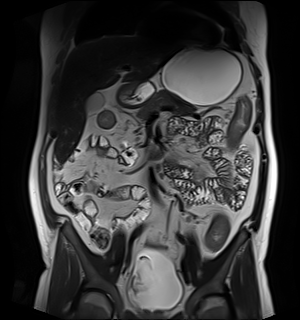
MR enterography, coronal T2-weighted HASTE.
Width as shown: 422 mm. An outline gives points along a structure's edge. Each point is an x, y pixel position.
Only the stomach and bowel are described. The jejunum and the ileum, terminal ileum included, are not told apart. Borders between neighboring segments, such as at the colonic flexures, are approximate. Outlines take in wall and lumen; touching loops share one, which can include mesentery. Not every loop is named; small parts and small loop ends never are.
The slice passes through the stomach on both sides of the midline, the duodenum on both sides of the midline, the small intestine (jejunum and ileum) on both sides of the midline, the ascending colon on the patient's right, the descending colon on the patient's left and the sigmoid colon.
Bowel segments:
- Stomach: outline (138, 80) (150, 81) (154, 84) (156, 89) (155, 92) (141, 104) (141, 101) (138, 98) (133, 98) (131, 96) (136, 88) (136, 83) (134, 81); outline (193, 47) (223, 48) (236, 55) (241, 62) (243, 69) (242, 79) (236, 90) (223, 102) (212, 106) (193, 105) (168, 91) (162, 85) (160, 72) (164, 64) (178, 52)
- Duodenum: outline (129, 81) (133, 81) (135, 83) (135, 88) (130, 96) (140, 101) (140, 104) (136, 108) (121, 107) (116, 101) (117, 89) (121, 84) (126, 84); outline (173, 116) (178, 116) (186, 119) (186, 123) (183, 126) (176, 129) (178, 133) (173, 137) (173, 140) (163, 157) (159, 160) (150, 160) (149, 157) (151, 154) (153, 152) (159, 151) (162, 148) (167, 134) (166, 126) (168, 119)
- Small intestine (jejunum and ileum): outline (54, 154) (56, 161) (60, 164) (61, 168) (62, 177) (59, 179) (61, 183) (69, 183) (81, 177) (85, 172) (87, 172) (96, 185) (105, 185) (110, 190) (123, 185) (142, 186) (150, 201) (150, 213) (143, 221) (134, 226) (115, 229) (110, 233) (107, 246) (104, 249) (99, 248) (91, 240) (88, 233) (81, 228) (74, 216) (66, 210) (56, 198) (53, 188), excluding the area inside outline (87, 192) (91, 192) (99, 198) (105, 197) (114, 201) (131, 199) (136, 201) (137, 205) (125, 216) (113, 216) (110, 221) (110, 228) (108, 229) (98, 224) (97, 215) (99, 209) (96, 202) (90, 196) (86, 196) (81, 204) (81, 207) (75, 203) (74, 199) (76, 197) (82, 196); outline (90, 134) (104, 136) (108, 140) (109, 144) (119, 151) (121, 150) (121, 142) (126, 140) (132, 146) (135, 147) (138, 152) (138, 157) (133, 165) (126, 166) (118, 163) (116, 159) (98, 155) (95, 148) (89, 148) (74, 161) (69, 161) (68, 158) (80, 138); outline (211, 115) (221, 117) (224, 122) (222, 127) (224, 139) (217, 145) (224, 150) (222, 156) (232, 163) (239, 147) (244, 145) (253, 161) (252, 172) (244, 205) (238, 211) (234, 211) (228, 205) (224, 205) (216, 201) (213, 204) (204, 203) (196, 205) (193, 204) (188, 207) (183, 206) (181, 194) (172, 187) (170, 184) (171, 180) (164, 172) (164, 162) (169, 162) (190, 168) (194, 174) (194, 180) (197, 182) (207, 177) (216, 176) (216, 173) (209, 161) (202, 156) (203, 152) (208, 146) (199, 148) (196, 145) (193, 137) (180, 134) (177, 131) (178, 128) (181, 128) (187, 123) (187, 120) (201, 120)
- Ascending colon: outline (103, 110) (110, 111) (116, 119) (116, 122) (111, 129) (103, 129) (97, 123) (97, 114)
- Descending colon: outline (216, 213) (221, 213) (225, 215) (229, 220) (229, 236) (225, 239) (222, 238) (210, 228) (213, 216); outline (244, 94) (250, 99) (252, 103) (251, 120) (239, 146) (234, 150) (231, 150) (225, 144) (226, 130) (232, 119) (233, 114) (236, 111) (237, 98)
- Sigmoid colon: outline (146, 241) (149, 241) (160, 245) (164, 245) (167, 247) (167, 250) (147, 247) (144, 244); outline (209, 228) (225, 241) (222, 246) (215, 252) (211, 251) (204, 245) (204, 235)